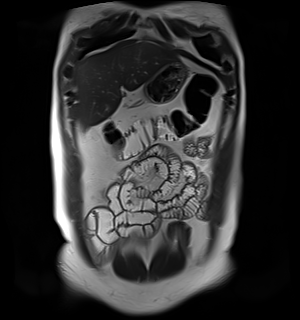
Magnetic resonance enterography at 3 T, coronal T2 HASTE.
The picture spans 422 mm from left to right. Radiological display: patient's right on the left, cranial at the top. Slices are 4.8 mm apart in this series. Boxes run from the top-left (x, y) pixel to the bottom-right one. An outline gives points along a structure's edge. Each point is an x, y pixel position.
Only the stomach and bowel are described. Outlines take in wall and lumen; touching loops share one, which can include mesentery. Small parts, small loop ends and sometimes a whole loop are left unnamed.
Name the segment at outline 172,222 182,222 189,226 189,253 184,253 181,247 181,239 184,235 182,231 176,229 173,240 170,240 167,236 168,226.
Sigmoid colon.
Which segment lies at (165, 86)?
Stomach.
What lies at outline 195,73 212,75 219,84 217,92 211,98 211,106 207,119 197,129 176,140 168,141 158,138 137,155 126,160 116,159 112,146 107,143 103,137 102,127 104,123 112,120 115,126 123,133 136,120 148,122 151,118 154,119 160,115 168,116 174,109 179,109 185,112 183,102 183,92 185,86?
Transverse colon.
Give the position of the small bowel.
Outline 157,143 168,146 179,156 182,161 192,162 198,170 206,176 207,190 204,199 206,203 207,218 205,220 198,219 195,216 186,219 163,218 158,230 152,237 120,237 110,244 104,251 98,253 93,246 91,236 87,231 85,217 93,207 107,205 107,188 110,184 119,180 119,172 124,167 129,165 132,161 136,160 151,145, excluding the area inside outline 150,168 153,168 155,170 155,173 163,180 159,186 153,190 151,190 143,185 137,185 135,182 136,177 143,176 147,170 and outline 181,175 183,176 185,181 183,186 180,189 178,193 176,193 171,197 167,198 167,197 172,192 173,188 176,186 179,182; box (183, 136) to (211, 158).
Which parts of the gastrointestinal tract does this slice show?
Seen on this image: the stomach, the small bowel on both sides of the midline, the transverse colon on both sides of the midline and the sigmoid colon to the left of the midline.